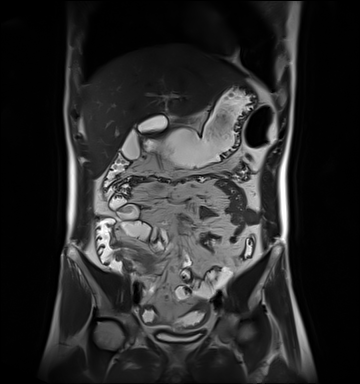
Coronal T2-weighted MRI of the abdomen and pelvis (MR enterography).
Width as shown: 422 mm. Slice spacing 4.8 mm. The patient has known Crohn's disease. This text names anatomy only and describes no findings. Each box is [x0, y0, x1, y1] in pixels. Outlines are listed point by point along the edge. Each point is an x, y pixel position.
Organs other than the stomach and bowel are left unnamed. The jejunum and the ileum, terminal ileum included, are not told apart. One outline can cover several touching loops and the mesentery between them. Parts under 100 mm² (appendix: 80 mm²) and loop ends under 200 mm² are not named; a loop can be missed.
Stomach and bowel:
- Stomach: outline 236,83 250,85 257,94 258,101 256,107 243,122 240,130 240,144 231,155 220,162 202,168 180,169 174,167 170,162 162,159 156,154 143,150 140,145 141,136 136,129 140,121 150,115 162,113 168,118 169,130 185,126 200,132 209,110 217,97 228,86
- Small bowel: outline 129,201 147,208 141,211 140,218 143,221 154,228 166,230 169,243 163,252 159,254 154,253 147,243 128,236 118,227 117,217 114,212 122,208; outline 125,252 130,252 134,254 140,253 153,259 154,262 152,264 152,269 148,274 145,266 142,263 139,263 133,260 133,259; box [140, 304, 159, 325]; outline 184,253 189,255 192,261 191,270 199,277 202,277 205,272 214,265 228,266 233,271 233,276 207,303 210,314 202,324 193,328 177,329 170,323 199,301 198,298 192,295 180,301 174,294 174,289 178,285 184,283 180,276; box [198, 205, 216, 220]; outline 223,177 233,179 238,183 238,185 245,192 247,206 259,214 259,221 253,225 246,225 239,235 237,241 234,243 231,243 229,238 233,234 236,227 230,221 230,217 224,211 230,200 223,191 214,184 215,180
- Cecum: outline 117,256 122,260 123,263 123,270 120,273 108,268 105,265
- Ascending colon: box [94, 215, 116, 265]
- Transverse colon: outline 132,129 137,132 140,155 124,171 121,175 122,178 130,175 157,175 176,178 179,180 191,175 212,173 218,170 232,170 240,159 247,153 252,157 251,161 247,160 246,162 254,171 254,173 247,181 242,183 239,183 233,178 225,176 203,182 188,180 179,182 176,185 156,181 141,183 133,188 132,195 122,207 116,211 112,211 109,209 107,202 102,197 100,187 105,173 116,156 117,152 124,143 127,134; box [244, 104, 273, 148]
- Descending colon: box [239, 234, 256, 261]
- Sigmoid colon: outline 206,231 210,231 213,234 222,237 222,243 220,244 215,239 211,241 211,245 215,250 214,254 211,254 208,249 202,247 199,243 200,233